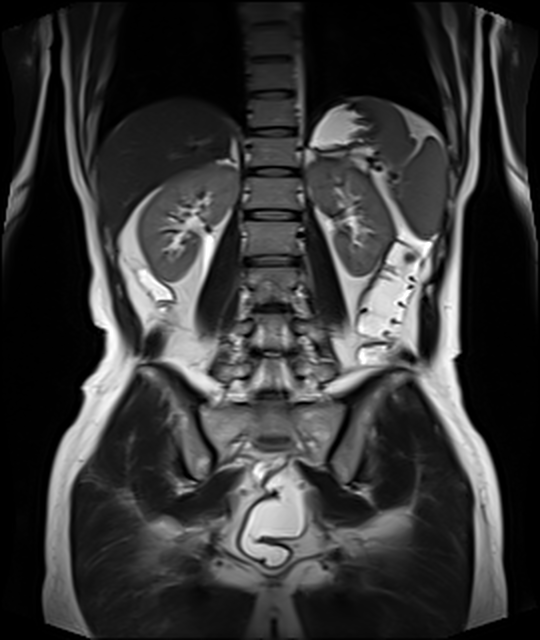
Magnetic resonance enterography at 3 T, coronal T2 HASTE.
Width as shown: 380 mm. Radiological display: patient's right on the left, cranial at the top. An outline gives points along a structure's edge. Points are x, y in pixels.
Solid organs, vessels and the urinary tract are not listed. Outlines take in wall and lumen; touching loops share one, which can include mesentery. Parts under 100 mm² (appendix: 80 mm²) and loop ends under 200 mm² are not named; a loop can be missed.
Seen on this image: the stomach on the patient's left, the ascending colon on the patient's right, the descending colon on the patient's left, the sigmoid colon and the rectum.
{"stomach": "outline 338,102 359,106 373,122 373,131 365,143 349,149 310,149 306,142 312,126 330,106", "ascending colon": "outline 140,268 147,268 160,282 173,288 175,303 165,313 160,312 165,312 166,306 158,303 156,307 140,285 136,275", "descending colon": "outline 400,228 407,228 422,240 431,240 433,245 419,272 387,361 375,367 362,367 354,357 356,348 362,343 362,338 354,331 356,302 380,267", "sigmoid colon": "outline 256,460 269,464 270,468 279,468 285,464 299,476 301,483 279,491 264,491 252,477 252,464", "rectum": "outline 298,484 303,484 307,498 307,531 299,539 287,542 293,555 285,565 266,569 236,549 236,532 244,512 256,498 264,492 279,492"}